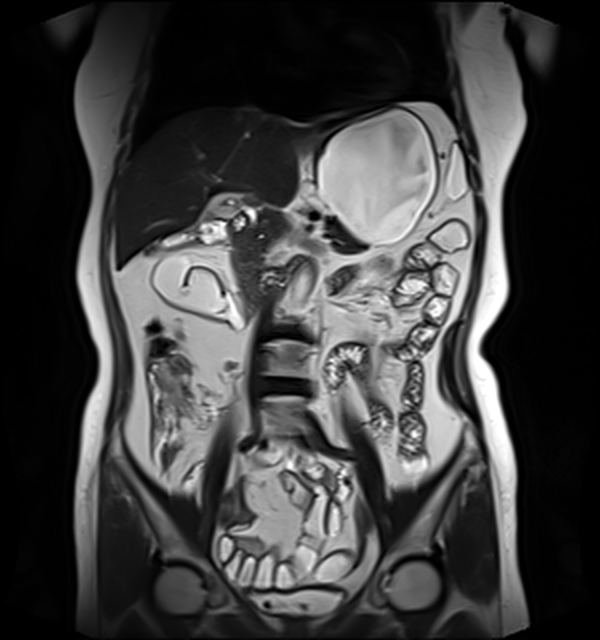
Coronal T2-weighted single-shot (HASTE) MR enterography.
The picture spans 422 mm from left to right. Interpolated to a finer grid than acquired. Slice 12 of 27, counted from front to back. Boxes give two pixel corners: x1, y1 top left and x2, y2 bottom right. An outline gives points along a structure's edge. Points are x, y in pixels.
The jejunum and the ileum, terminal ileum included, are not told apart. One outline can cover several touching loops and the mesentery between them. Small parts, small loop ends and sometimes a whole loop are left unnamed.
Seen on this image: the stomach, the duodenum on both sides, the small intestine on both sides, the cecum on the right side, the ascending colon on the right side, the transverse colon on the right side, the descending colon on the left side and the sigmoid colon.
The stomach is seen at box x1=314 y1=106 x2=439 y2=247.
Duodenum, 3 separate parts: box x1=228 y1=212 x2=251 y2=233; outline 292,256 305,256 309,261 295,270 283,291 270,287 261,296 259,307 250,317 248,298 254,293 256,274 262,268 275,270; outline 346,266 355,266 357,273 337,295 330,295 322,285 322,280 338,268.
Small intestine, 4 separate parts: outline 190,388 198,408 204,398 209,398 215,404 215,417 205,429 198,429 187,417 182,417 180,408 186,401; outline 304,460 317,460 332,474 338,468 347,470 351,495 341,504 341,531 325,540 313,575 291,589 236,585 224,575 218,559 220,536 234,524 239,524 246,510 251,510 255,521 251,527 236,531 235,535 238,538 259,538 266,550 275,548 282,560 287,558 294,551 300,535 302,512 290,503 278,474 290,462 297,464; outline 428,234 429,241 443,252 441,257 457,268 459,283 451,298 451,309 445,323 431,349 421,358 425,364 425,399 419,410 425,422 423,449 417,455 404,455 400,449 400,422 389,435 378,437 368,425 368,410 352,376 346,375 337,389 330,389 324,377 324,364 328,352 340,342 367,344 371,379 379,390 379,397 396,418 408,411 400,401 408,370 403,361 384,353 382,344 401,342 406,337 410,328 420,321 424,300 396,309 384,297 384,288 396,281 392,274 400,267 404,252 425,240; box x1=368 y1=256 x2=391 y2=273.
Cecum: box x1=146 y1=388 x2=185 y2=465.
Ascending colon, 2 separate parts: box x1=144 y1=318 x2=193 y2=397; box x1=154 y1=232 x2=197 y2=249.
The transverse colon appears in 2 parts: outline 184,246 181,251 191,258 194,266 211,268 233,294 235,303 247,316 247,325 241,331 230,331 219,321 202,319 191,313 178,313 152,289 150,272 166,253 164,248 179,250; box x1=196 y1=218 x2=229 y2=245.
The descending colon appears in 2 parts: box x1=430 y1=218 x2=471 y2=253; box x1=444 y1=140 x2=467 y2=199.
Sigmoid colon, 2 separate parts: box x1=314 y1=548 x2=359 y2=581; outline 424,448 429,454 429,465 423,471 406,471 398,461 398,454 401,452 404,456 413,458.